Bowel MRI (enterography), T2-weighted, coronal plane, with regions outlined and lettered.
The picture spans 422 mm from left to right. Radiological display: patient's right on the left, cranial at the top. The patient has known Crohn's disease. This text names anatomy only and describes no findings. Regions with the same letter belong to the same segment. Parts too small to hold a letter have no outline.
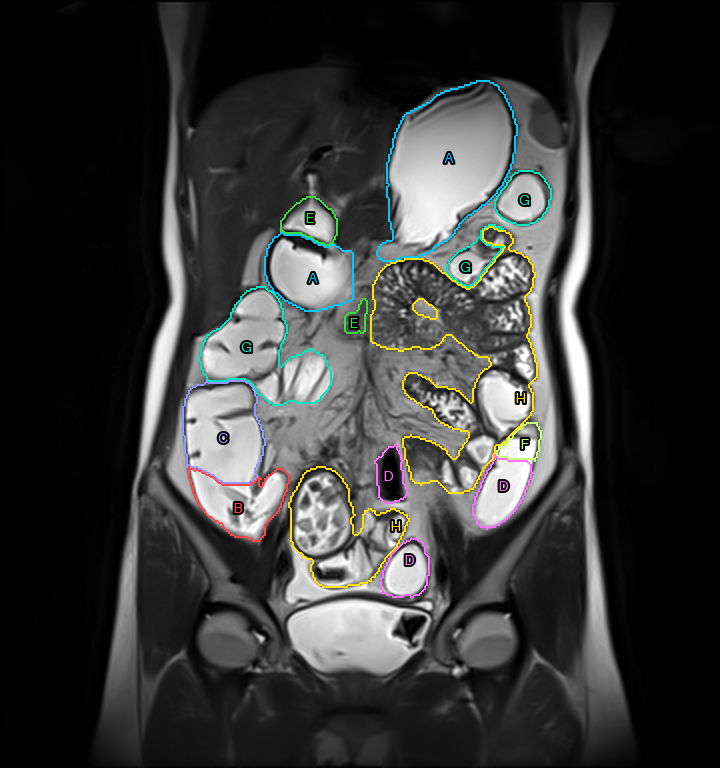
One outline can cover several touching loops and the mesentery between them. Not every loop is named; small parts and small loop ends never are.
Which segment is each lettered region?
A: stomach
B: cecum
C: ascending colon
D: sigmoid colon
E: duodenum
F: descending colon
G: transverse colon
H: small intestine